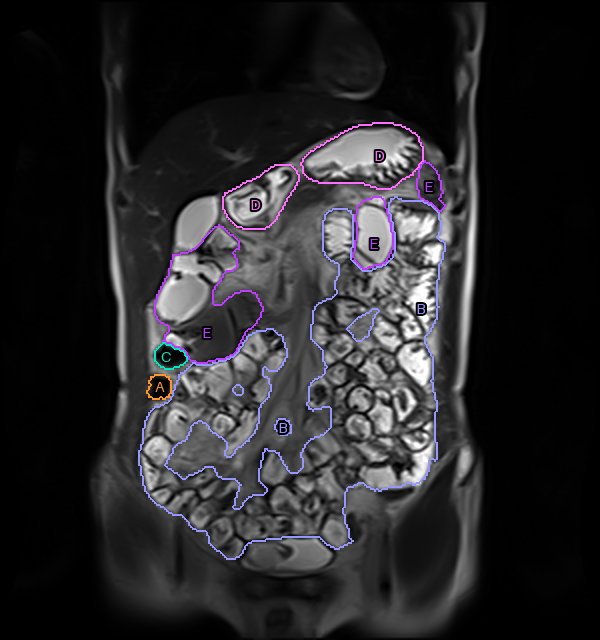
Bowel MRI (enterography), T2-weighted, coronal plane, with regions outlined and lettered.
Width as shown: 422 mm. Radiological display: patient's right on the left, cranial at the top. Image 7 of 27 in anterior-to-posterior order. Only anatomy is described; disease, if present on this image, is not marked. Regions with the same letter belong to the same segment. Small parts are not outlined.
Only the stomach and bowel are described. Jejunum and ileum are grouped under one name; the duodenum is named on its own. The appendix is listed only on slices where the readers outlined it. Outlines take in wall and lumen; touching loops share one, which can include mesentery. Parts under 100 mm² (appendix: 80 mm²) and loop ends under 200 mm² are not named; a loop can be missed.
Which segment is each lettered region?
A: cecum
B: small intestine
C: ascending colon
D: stomach
E: transverse colon